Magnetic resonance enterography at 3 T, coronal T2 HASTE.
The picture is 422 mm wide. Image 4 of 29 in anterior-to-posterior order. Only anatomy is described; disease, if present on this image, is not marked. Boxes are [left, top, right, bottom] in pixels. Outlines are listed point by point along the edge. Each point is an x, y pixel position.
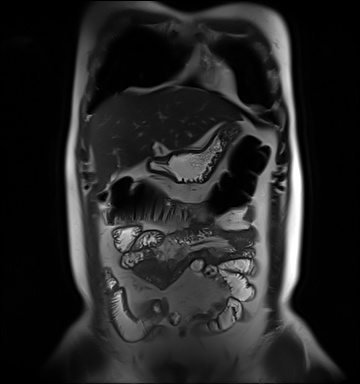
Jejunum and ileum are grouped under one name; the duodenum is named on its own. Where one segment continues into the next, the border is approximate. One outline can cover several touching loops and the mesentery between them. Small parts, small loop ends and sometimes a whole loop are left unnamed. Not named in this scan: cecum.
The slice passes through the stomach on both sides of the midline, the small intestine on both sides of the midline, the ascending colon on the patient's right and the transverse colon on both sides of the midline.
{"stomach": "outline 227,122 238,123 242,127 242,132 230,144 223,158 205,182 176,183 167,177 149,172 146,169 146,162 151,157 165,156 181,150 198,150 202,148 213,133", "small intestine": "outline 105,267 110,268 119,284 125,289 127,304 132,313 137,315 139,307 144,302 165,298 168,302 168,310 176,311 180,314 179,323 172,325 165,316 157,323 163,325 167,329 165,335 152,338 146,337 135,342 123,340 115,330 109,316 108,300 105,294 103,278 103,269; outline 247,205 253,205 255,208 255,218 251,223 258,234 254,244 254,258 258,269 254,276 247,278 256,288 256,294 253,299 242,303 240,320 232,321 232,325 226,330 210,334 199,334 193,330 196,322 191,320 193,315 206,313 215,303 223,303 230,295 229,290 220,286 216,281 187,268 173,283 162,290 137,276 130,269 124,269 119,265 121,253 115,248 111,236 111,230 115,227 136,223 140,224 145,230 157,229 164,233 169,233 186,228 192,221 196,221 206,225 215,222 224,228 241,228 244,225 242,215, excluding the area inside outline 212,237 223,239 226,241 227,244 222,247 200,246 206,243 208,239, outline 166,245 173,246 176,248 175,252 171,256 167,255 167,251 168,250 165,246 163,246 and outline 217,311 218,312 217,313 217,314 214,317 213,317 213,316 214,315 214,314 215,313 215,312 216,312", "ascending colon": "outline 106,190 108,193 107,208 109,221 107,224 104,223 101,214 101,204 97,198 100,193", "transverse colon": "outline 247,134 257,137 264,144 268,145 271,153 265,169 258,176 255,192 250,202 245,206 228,211 216,218 213,223 206,224 192,220 188,226 176,229 144,220 127,224 107,225 110,221 108,189 119,178 130,176 134,179 147,179 160,188 171,199 198,204 206,198 211,187 219,180 220,175 227,170 227,160 230,152 238,141"}